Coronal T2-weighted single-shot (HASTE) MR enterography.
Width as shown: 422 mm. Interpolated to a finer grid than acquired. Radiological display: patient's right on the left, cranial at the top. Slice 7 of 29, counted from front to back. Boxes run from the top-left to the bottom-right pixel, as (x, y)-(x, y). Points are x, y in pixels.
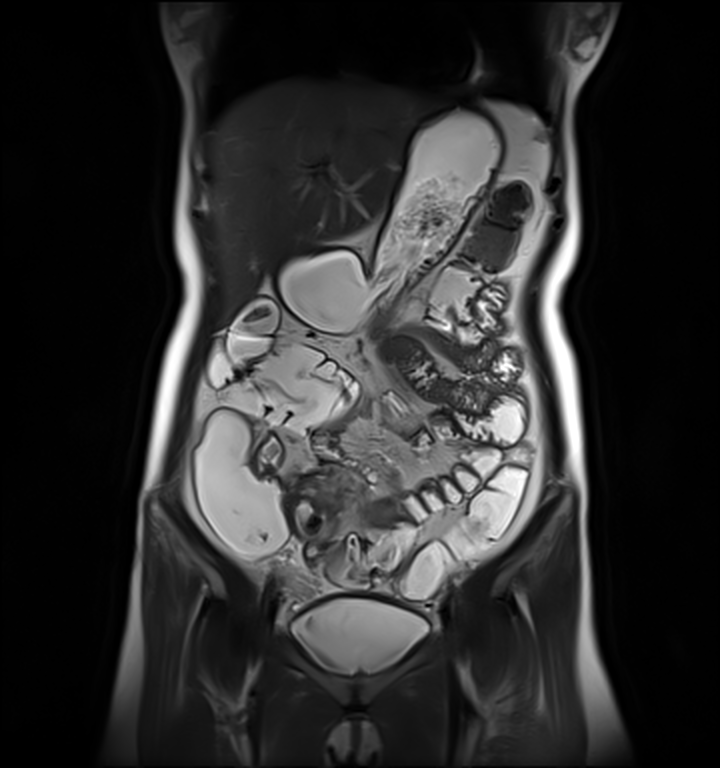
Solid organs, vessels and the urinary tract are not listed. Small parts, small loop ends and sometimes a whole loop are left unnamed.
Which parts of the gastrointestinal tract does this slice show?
This slice shows the stomach on both sides of the midline, the small intestine on both sides of the midline, the cecum to the right of the midline, the ascending colon to the right of the midline, the transverse colon on both sides of the midline, the descending colon to the left of the midline and the sigmoid colon.
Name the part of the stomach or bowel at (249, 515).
Cecum.
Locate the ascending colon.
Box (190, 398)-(255, 477).
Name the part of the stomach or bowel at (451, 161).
Stomach.
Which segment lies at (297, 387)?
Transverse colon.